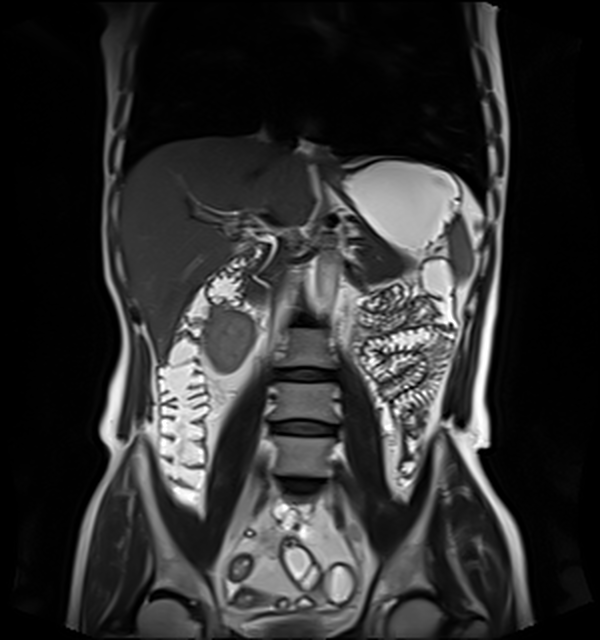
Magnetic resonance enterography at 3 T, coronal T2 HASTE.
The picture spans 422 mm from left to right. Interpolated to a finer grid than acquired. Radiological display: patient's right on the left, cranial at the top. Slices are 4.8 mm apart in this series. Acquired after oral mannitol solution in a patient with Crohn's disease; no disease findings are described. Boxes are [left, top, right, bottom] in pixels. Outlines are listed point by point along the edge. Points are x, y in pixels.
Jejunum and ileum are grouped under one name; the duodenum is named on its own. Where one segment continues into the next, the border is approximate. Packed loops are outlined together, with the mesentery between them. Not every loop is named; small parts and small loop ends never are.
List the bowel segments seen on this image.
Seen on this image: the stomach on the patient's left, the duodenum, the small intestine (jejunum and ileum) on both sides of the midline, the cecum on the patient's right, the ascending colon on the patient's right, the transverse colon on the patient's right, the descending colon on the patient's left and the sigmoid colon.
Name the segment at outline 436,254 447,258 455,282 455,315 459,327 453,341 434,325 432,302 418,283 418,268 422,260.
Descending colon.
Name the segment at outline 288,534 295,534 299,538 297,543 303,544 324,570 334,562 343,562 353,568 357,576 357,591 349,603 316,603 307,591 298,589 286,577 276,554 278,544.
Sigmoid colon.
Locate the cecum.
Box [174, 488, 199, 503].
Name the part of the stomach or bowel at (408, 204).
Stomach.
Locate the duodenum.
Outline 248,236 255,236 260,242 273,244 263,267 245,282 247,301 256,312 265,310 269,314 263,327 249,313 225,305 210,305 204,295 204,284 208,276 221,268 234,254 239,254 244,249 244,240.